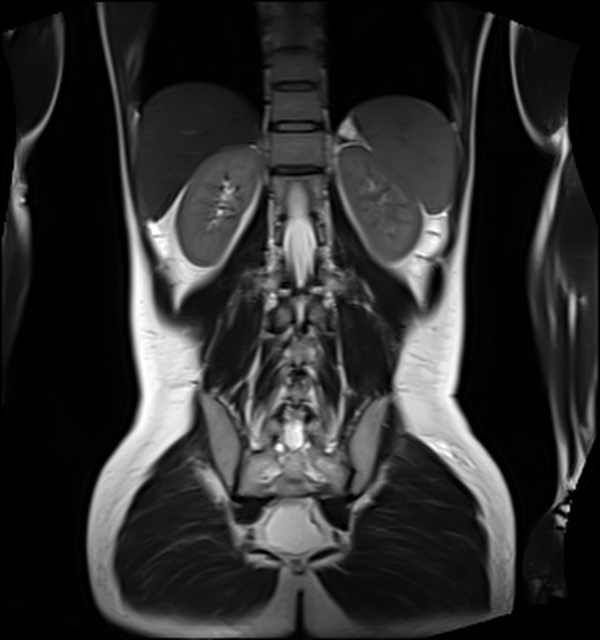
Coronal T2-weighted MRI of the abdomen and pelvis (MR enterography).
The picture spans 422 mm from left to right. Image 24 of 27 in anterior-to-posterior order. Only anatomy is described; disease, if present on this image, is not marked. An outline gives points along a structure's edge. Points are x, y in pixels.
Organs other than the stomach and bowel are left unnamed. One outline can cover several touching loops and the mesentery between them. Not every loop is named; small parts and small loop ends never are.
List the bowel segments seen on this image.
The slice passes through the ascending colon on the right side, the descending colon on the left side and the rectum.
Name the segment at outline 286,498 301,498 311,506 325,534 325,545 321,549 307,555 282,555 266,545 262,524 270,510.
Rectum.
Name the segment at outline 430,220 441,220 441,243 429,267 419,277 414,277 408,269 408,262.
Descending colon.
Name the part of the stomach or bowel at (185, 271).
Ascending colon.